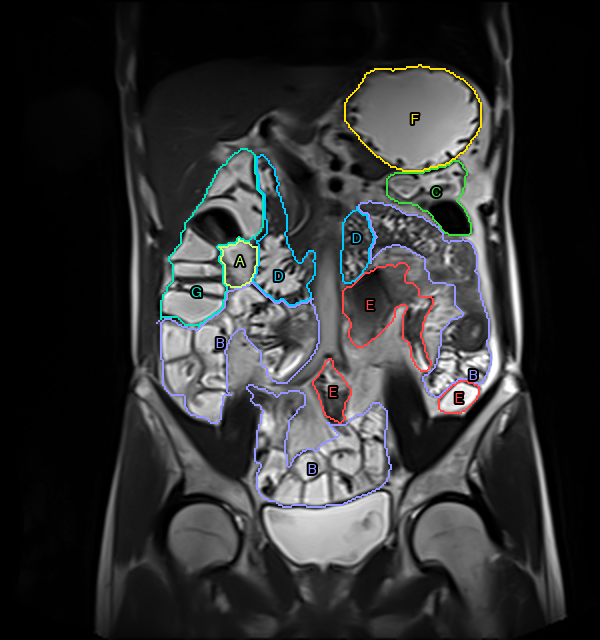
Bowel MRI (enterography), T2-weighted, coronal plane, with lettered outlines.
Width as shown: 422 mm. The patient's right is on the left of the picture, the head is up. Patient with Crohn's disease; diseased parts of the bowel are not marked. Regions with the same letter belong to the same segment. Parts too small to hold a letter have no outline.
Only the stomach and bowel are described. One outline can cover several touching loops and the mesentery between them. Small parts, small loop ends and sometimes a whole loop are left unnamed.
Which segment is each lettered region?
A: transverse colon
B: small bowel
C: descending colon
D: duodenum
E: sigmoid colon
F: stomach
G: ascending colon